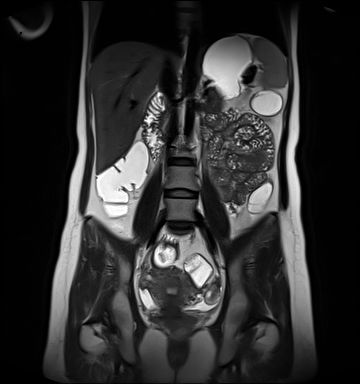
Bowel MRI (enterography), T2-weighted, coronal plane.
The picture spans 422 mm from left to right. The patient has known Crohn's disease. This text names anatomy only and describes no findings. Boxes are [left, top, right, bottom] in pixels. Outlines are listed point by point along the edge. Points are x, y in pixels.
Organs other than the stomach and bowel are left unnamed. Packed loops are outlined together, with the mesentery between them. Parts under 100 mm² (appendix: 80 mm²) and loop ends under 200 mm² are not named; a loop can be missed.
The stomach occupies box [200, 34, 253, 100].
The duodenum lies in 2 separate regions: box [141, 90, 165, 163]; outline 204,116 205,116 207,120 207,123 205,126 212,131 212,135 208,140 206,145 204,144 204,141 202,139 204,126 202,119.
The small intestine (jejunum and ileum) lies in 2 separate regions: box [150, 241, 177, 269]; box [205, 108, 274, 217].
Ascending colon: outline 136,140 141,141 148,152 147,176 139,188 129,193 126,214 112,219 107,216 103,208 103,203 97,195 95,176 122,156.
Descending colon, 2 separate parts: outline 267,178 272,182 272,193 259,215 253,217 247,209 248,196; box [249, 90, 283, 116].
The sigmoid colon appears in 2 parts: outline 164,234 174,234 176,236 181,252 179,256 178,256 173,244 166,242 162,238; box [183, 253, 213, 288].